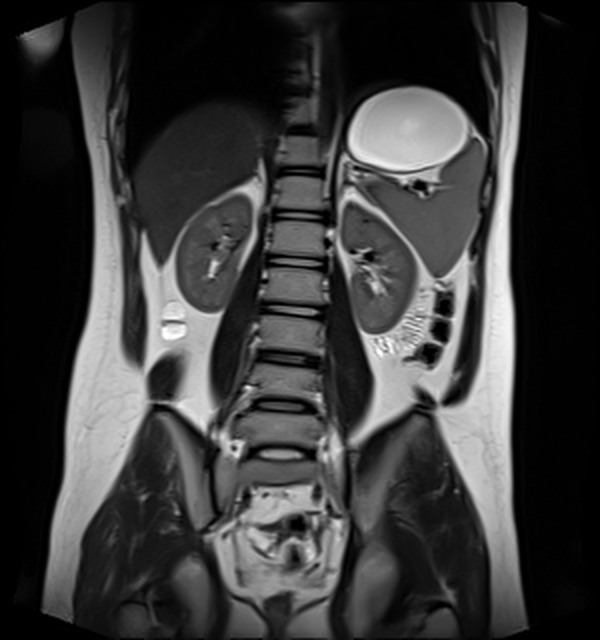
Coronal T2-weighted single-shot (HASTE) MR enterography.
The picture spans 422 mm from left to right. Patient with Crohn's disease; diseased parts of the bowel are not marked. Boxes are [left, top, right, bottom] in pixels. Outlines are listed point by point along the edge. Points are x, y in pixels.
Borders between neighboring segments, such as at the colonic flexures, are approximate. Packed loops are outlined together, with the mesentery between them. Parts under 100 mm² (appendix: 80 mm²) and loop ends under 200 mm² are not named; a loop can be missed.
Stomach: box [344, 84, 471, 173].
The small bowel is seen at outline 414,308 421,308 427,314 423,337 415,349 407,355 376,355 372,340 378,334 395,334 400,329 404,314.
The ascending colon occupies box [158, 292, 187, 341].
The descending colon occupies outline 438,282 451,284 455,292 451,337 439,363 433,369 426,369 421,363 402,363 402,358 409,356 418,344 432,339 428,326 432,319 434,288.
The sigmoid colon lies at box [246, 512, 325, 561].
Rectum: box [264, 592, 295, 625].